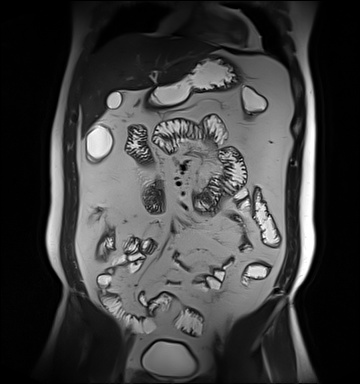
Coronal T2-weighted single-shot (HASTE) MR enterography.
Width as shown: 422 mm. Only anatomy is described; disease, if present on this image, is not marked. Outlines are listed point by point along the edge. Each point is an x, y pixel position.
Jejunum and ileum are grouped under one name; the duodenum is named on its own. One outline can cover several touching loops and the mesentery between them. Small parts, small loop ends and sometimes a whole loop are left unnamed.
The stomach lies at outline 213,55 223,56 239,68 242,81 238,85 225,91 194,92 185,102 175,107 157,110 148,110 144,107 145,94 155,85 171,83 180,79 198,61.
The small bowel lies in 9 separate regions: outline 113,226 115,227 116,232 116,249 111,250 108,258 101,262 96,257 98,241 101,234 104,232 108,233; outline 132,235 141,239 152,238 157,242 157,247 152,253 146,256 140,268 134,273 130,273 122,265 117,266 108,290 120,296 122,306 127,312 137,316 145,316 147,314 150,317 153,317 152,319 156,324 156,328 149,334 136,334 125,329 101,304 97,295 99,288 96,277 106,268 111,266 113,261 123,253 125,242; outline 133,124 141,124 147,129 147,144 154,161 150,165 140,165 125,151 127,127; outline 137,169 140,170 152,181 156,178 156,174 159,175 163,181 163,189 165,194 165,211 163,213 151,214 145,209 141,198 142,189 140,179 136,174; outline 141,290 144,290 145,296 149,299 146,303 146,310 140,304 137,298 138,293; outline 212,113 220,117 228,132 228,137 223,145 234,146 244,159 247,170 245,186 249,192 250,211 238,209 233,199 229,197 220,201 219,210 213,216 197,213 192,205 192,193 200,192 211,177 222,173 222,166 216,153 200,140 185,140 178,145 175,152 168,154 151,140 155,126 163,120 181,117 198,123 205,115; outline 175,250 179,252 179,256 176,259 182,262 185,265 188,266 190,268 189,270 187,270 181,267 178,264 176,263 175,261 172,260 172,256 174,254; outline 230,256 234,257 234,261 225,270 225,277 219,290 209,290 204,292 193,283 193,280 196,276 209,273 210,266 221,266; outline 228,210 232,210 243,219 245,233 252,244 251,250 244,252 239,250 238,246 241,242 242,226 223,213 224,211.
The ascending colon is seen at outline 96,122 103,123 112,131 114,143 110,152 101,162 91,163 84,156 84,142 87,129.
The transverse colon is seen at outline 245,85 251,86 266,98 268,106 264,111 242,110 240,91.
The descending colon appears in 3 parts: outline 244,110 262,112 257,115 252,121 247,122 243,118; outline 259,260 270,264 271,270 269,274 261,279 252,279 245,276 243,274 243,268 249,262; outline 254,183 259,185 266,198 268,210 280,233 281,243 279,247 270,248 260,241 260,229 252,218 250,204 250,194.
Sigmoid colon, 2 separate parts: outline 163,291 171,292 177,298 171,303 171,306 167,311 157,311 154,316 150,316 147,313 148,301 152,297 156,297; outline 184,306 188,306 202,315 204,320 202,335 198,337 189,336 173,325 174,318.